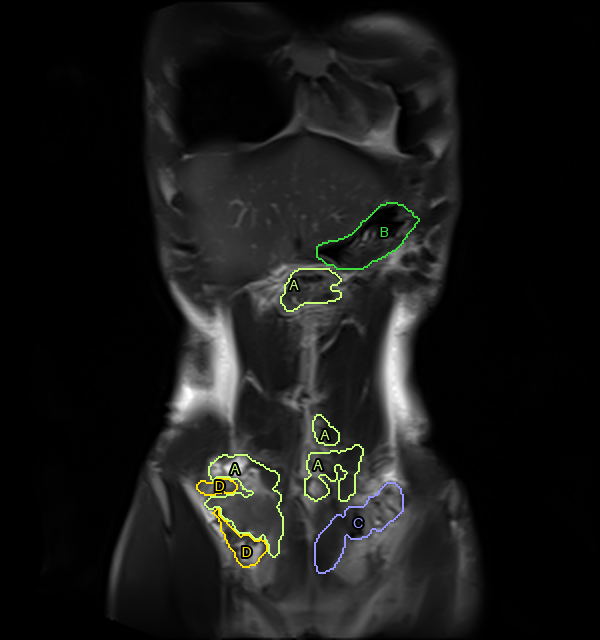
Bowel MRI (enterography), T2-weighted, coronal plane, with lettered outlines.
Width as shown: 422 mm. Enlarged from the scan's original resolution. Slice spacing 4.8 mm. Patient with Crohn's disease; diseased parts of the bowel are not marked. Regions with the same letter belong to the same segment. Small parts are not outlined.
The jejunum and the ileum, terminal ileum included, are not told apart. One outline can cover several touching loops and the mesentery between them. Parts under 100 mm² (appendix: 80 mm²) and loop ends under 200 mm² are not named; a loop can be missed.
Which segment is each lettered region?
A: small intestine (jejunum and ileum)
B: stomach
C: sigmoid colon
D: cecum